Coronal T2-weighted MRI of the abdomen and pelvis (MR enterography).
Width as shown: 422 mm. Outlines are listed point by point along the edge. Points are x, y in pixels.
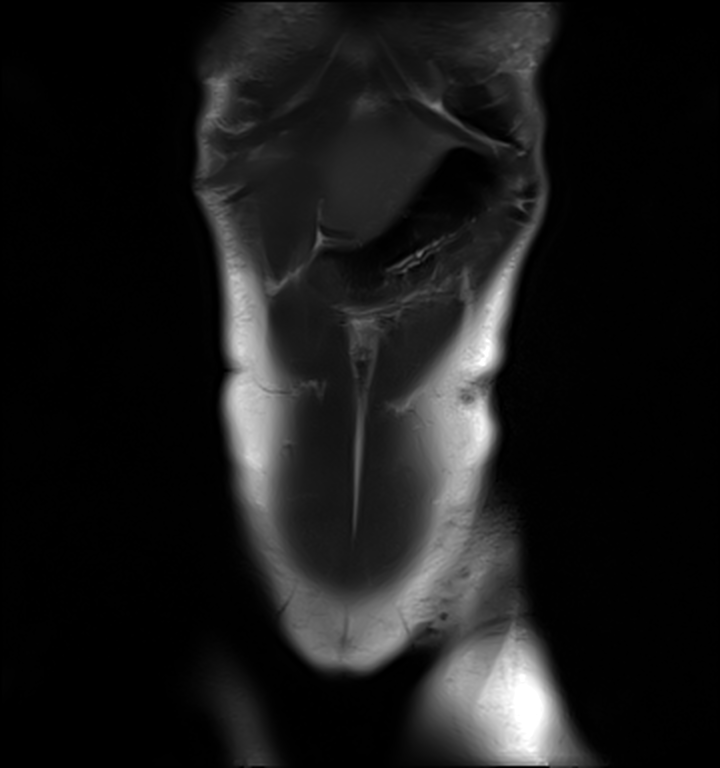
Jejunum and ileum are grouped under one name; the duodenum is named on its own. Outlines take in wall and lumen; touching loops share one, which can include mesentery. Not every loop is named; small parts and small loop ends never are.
Seen on this image: the stomach on both sides.
{"stomach": "outline 474,142 495,150 509,166 509,177 481,239 451,281 433,293 408,299 383,313 344,313 335,303 306,289 304,276 322,248 355,248 377,236 402,213 444,150"}